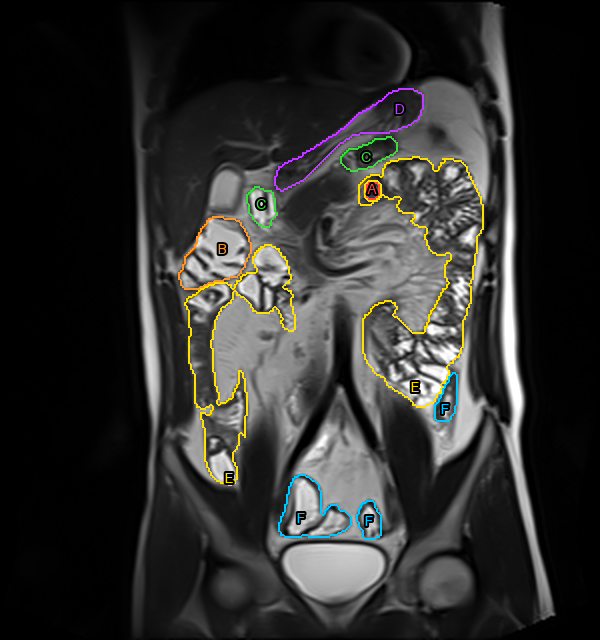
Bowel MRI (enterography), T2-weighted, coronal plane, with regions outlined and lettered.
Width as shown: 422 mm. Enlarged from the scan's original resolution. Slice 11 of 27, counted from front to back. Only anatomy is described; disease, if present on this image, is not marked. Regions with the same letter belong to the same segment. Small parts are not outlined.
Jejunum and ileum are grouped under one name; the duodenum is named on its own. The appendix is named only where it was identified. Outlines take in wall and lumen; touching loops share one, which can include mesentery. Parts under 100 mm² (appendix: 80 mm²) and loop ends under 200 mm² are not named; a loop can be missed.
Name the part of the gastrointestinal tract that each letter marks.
A: duodenum
B: ascending colon
C: transverse colon
D: stomach
E: small intestine (jejunum and ileum)
F: sigmoid colon